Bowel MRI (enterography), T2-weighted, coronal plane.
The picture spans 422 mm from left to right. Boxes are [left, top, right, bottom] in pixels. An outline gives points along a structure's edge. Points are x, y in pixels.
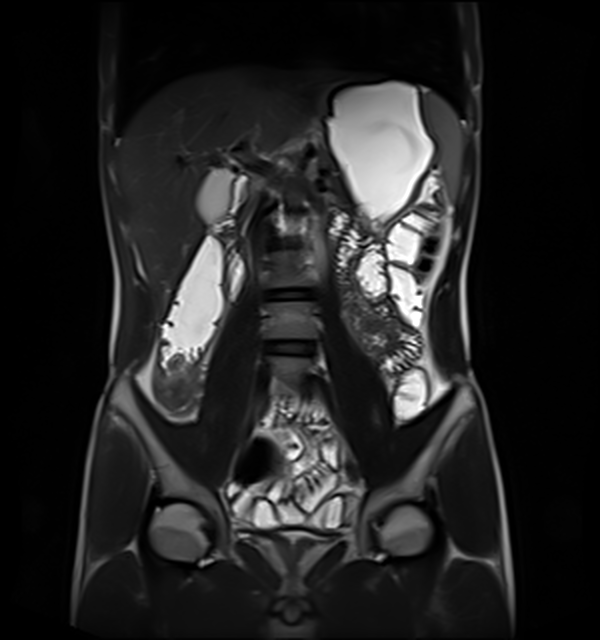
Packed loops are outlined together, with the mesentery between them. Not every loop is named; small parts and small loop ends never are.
Seen on this image: the stomach on the patient's left, the duodenum on both sides of the midline, the small intestine on both sides of the midline, the appendix on the patient's right, the cecum on the patient's right, the ascending colon on the patient's right, the transverse colon on the patient's left, the descending colon on the patient's left and the sigmoid colon on both sides of the midline.
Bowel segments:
- Stomach: box [322, 78, 437, 231]
- Duodenum: outline 240,172 245,172 251,178 249,199 241,212 241,237 247,256 247,277 237,299 230,301 226,297 222,246 220,240 210,231 210,226 226,213 230,203 230,184; outline 332,208 347,212 351,218 351,225 341,232 335,251 328,247 324,239 324,230 330,221
- Small intestine: outline 282,396 297,396 306,408 319,408 327,414 331,431 339,442 339,485 317,504 303,523 260,529 232,515 224,488 233,478 236,484 244,488 249,486 256,496 261,496 264,488 280,473 282,432 262,429 260,418, minus the area inside outline 292,424 299,424 301,431 306,436 321,436 321,439 319,440 317,447 315,449 312,449 311,451 308,451 306,449 306,444 304,443 302,436 295,429 292,429 290,427; outline 352,220 383,242 389,297 401,319 421,332 423,353 419,361 397,379 388,379 360,343 334,275 334,252 342,232 352,225
- Appendix: outline 198,386 203,388 201,391 205,395 203,397 198,397 195,405 183,417 172,419 168,412 170,410 175,410 178,406 183,406 190,399 192,392
- Cecum: outline 160,350 167,350 175,356 182,368 197,366 203,372 203,379 191,392 189,399 169,411 162,409 152,399 150,368 156,363
- Ascending colon: box [158, 232, 227, 367]
- Transverse colon: outline 428,174 439,176 441,191 436,189 431,197 445,211 439,220 437,237 425,244 427,253 413,266 413,277 423,294 423,317 419,327 412,327 402,319 390,297 384,236 396,220 412,209 416,192
- Descending colon: box [392, 366, 431, 405]; outline 440,226 443,226 443,237 437,253 433,256 435,265 431,273 422,279 416,271 416,264 428,253 426,244 432,238 438,237
- Sigmoid colon: box [234, 436, 279, 487]; box [310, 492, 355, 531]; box [392, 402, 425, 421]